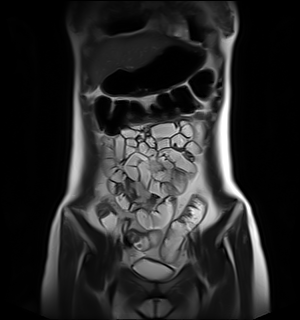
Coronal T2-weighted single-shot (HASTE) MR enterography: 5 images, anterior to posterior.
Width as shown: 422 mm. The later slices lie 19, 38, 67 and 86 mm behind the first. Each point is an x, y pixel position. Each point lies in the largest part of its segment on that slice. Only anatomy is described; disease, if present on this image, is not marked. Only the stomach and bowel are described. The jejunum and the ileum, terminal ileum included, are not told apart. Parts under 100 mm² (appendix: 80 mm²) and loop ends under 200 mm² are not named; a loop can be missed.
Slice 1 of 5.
Stomach (176, 62), small bowel (187, 130), transverse colon (110, 116), descending colon (197, 209), sigmoid colon (179, 229).
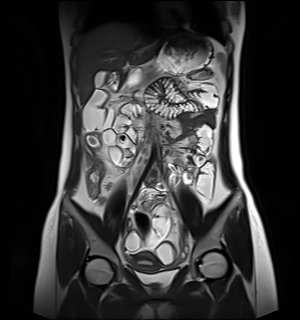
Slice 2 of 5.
Stomach (185, 54), small bowel (209, 132), cecum (90, 161), ascending colon (93, 143), transverse colon (95, 117), descending colon (206, 179), sigmoid colon (166, 252).
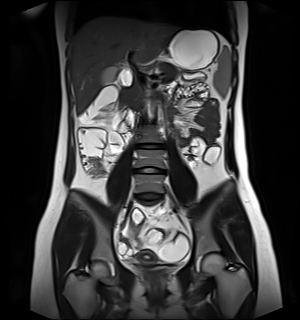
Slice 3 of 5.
Stomach (190, 49), duodenum (130, 117), small bowel (202, 147), cecum (93, 168), ascending colon (92, 141), descending colon (211, 156), sigmoid colon (177, 249).
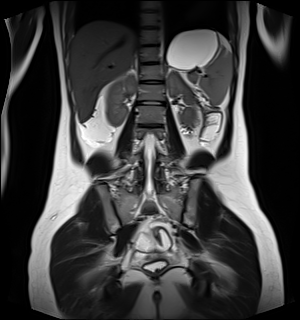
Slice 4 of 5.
Stomach (194, 48), small bowel (187, 131), ascending colon (96, 131), descending colon (212, 117), sigmoid colon (160, 242), rectum (154, 266).
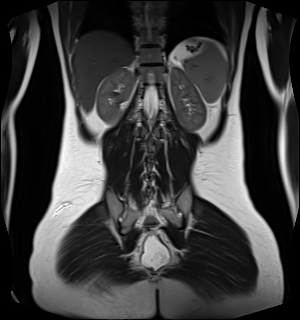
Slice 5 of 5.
Stomach (190, 48), rectum (155, 255).
In order along the tract: stomach on slices 1, 2, 3, 4 and 5; duodenum on slice 3; small bowel on slices 1, 2, 3 and 4; cecum on slices 2 and 3; ascending colon on slices 2, 3 and 4; transverse colon on slices 1 and 2; descending colon on slices 1, 2, 3 and 4; sigmoid colon on slices 1, 2, 3 and 4; rectum on slices 4 and 5.